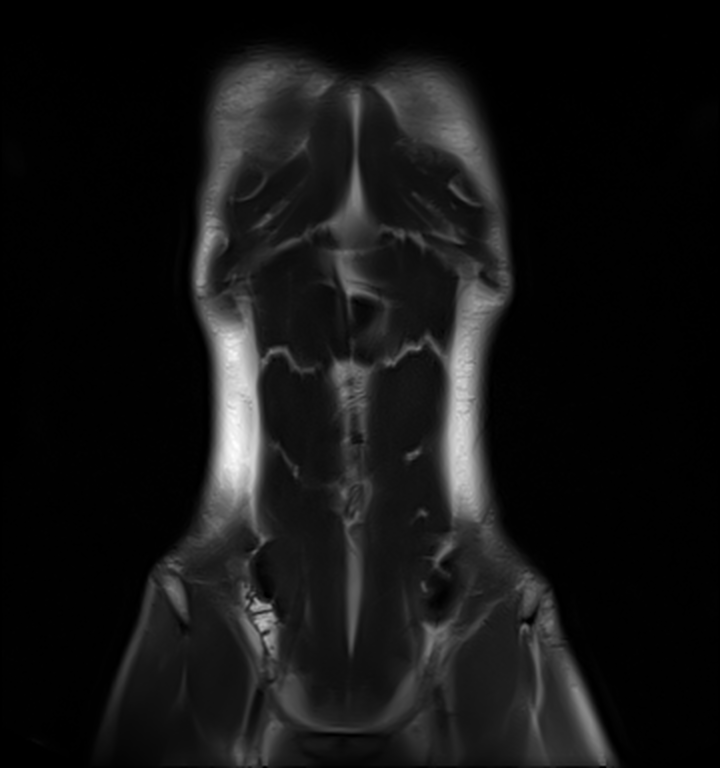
Magnetic resonance enterography at 3 T, coronal T2 HASTE.
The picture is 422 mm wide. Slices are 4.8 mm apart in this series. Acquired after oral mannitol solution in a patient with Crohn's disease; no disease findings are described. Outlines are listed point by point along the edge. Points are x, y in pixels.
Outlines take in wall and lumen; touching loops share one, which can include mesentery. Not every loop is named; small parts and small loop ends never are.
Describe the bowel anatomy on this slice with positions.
The small bowel is seen at outline 250,590 269,592 281,612 283,629 275,651 266,651 260,634 246,613 244,598.
Sigmoid colon: outline 452,552 457,554 453,584 455,599 449,617 441,623 432,623 426,617 424,586 434,572 442,571 442,558.